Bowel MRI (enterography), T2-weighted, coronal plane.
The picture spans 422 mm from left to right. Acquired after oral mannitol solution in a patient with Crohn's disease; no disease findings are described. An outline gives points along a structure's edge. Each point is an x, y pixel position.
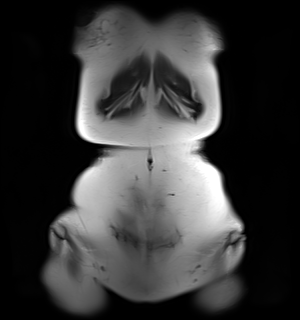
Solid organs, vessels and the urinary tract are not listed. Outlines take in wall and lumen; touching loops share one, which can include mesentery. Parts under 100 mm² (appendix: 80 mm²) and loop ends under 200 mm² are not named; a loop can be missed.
No stomach, small bowel, colon or rectum is identified on this slice.